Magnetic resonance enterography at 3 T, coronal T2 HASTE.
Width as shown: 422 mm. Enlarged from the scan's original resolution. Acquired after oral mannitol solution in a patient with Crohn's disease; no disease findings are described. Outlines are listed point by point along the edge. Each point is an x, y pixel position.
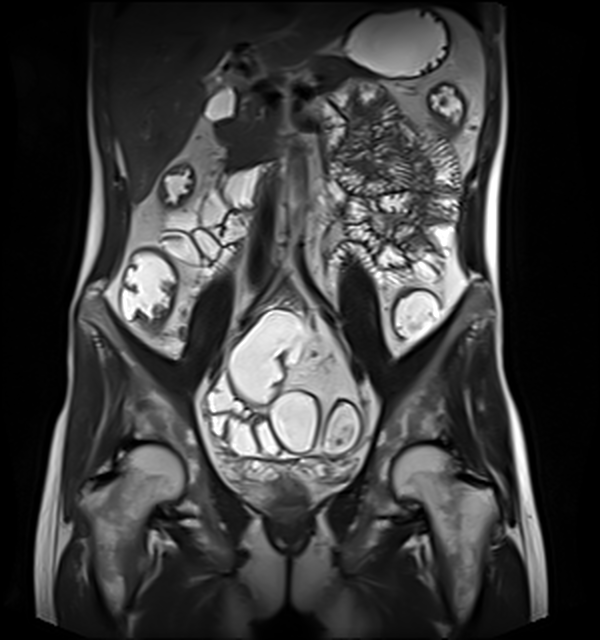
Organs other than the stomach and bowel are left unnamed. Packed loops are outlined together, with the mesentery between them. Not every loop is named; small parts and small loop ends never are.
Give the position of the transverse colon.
Outline 438,82 451,82 463,94 467,105 459,115 434,117 428,111 426,92.
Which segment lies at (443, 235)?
Jejunum/ileum.
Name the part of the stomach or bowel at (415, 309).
Descending colon.
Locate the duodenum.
Outline 220,86 233,86 237,90 239,111 231,119 208,121 204,117 206,100; outline 266,160 275,160 281,167 277,173 261,180 257,207 253,211 244,211 226,203 216,189 218,176 224,170 247,168; outline 322,106 335,108 345,118 345,133 335,154 337,171 333,175 328,173 330,162 326,153 326,122 322,117.
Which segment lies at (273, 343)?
Sigmoid colon.
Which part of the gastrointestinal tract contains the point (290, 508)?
Rectum.
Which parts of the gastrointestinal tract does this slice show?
This slice shows the stomach on the left side, the duodenum on both sides, the jejunum/ileum on both sides, the cecum on the right side, the ascending colon on the right side, the transverse colon on the left side, the descending colon on the left side, the sigmoid colon on both sides and the rectum.